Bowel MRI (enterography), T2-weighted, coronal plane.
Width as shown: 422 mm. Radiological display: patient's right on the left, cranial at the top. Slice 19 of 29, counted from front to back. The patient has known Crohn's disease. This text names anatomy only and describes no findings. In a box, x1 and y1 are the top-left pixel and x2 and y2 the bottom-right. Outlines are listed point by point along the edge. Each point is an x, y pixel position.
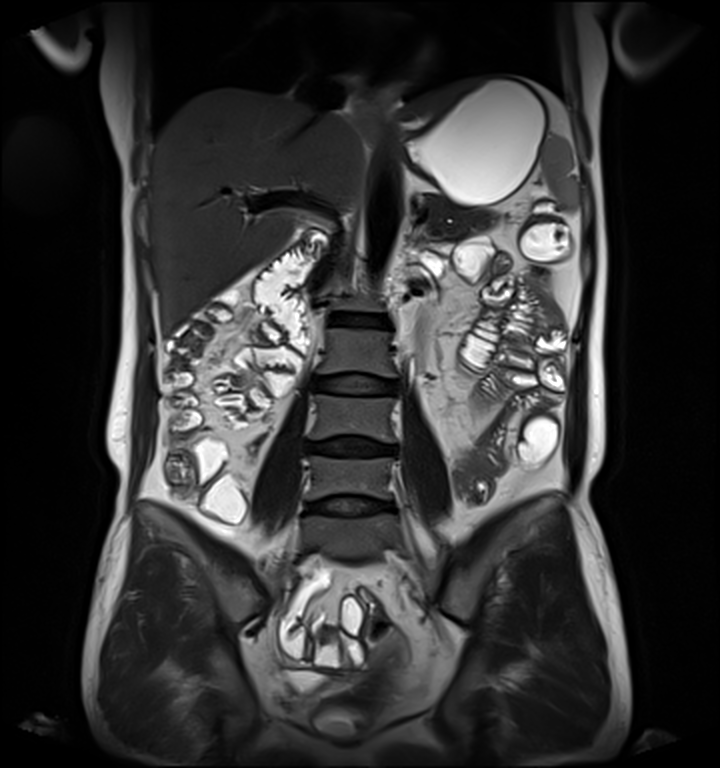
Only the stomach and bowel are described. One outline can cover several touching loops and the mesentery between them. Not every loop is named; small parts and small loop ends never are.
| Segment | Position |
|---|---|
| stomach | box x1=404 y1=76 x2=549 y2=207 |
| duodenum | outline 306,226 327,230 329,243 301,286 311,326 307,334 309,345 302,351 286,341 284,332 273,321 258,313 250,301 250,284; box x1=416 y1=248 x2=449 y2=283 |
| small intestine | box x1=196 y1=468 x2=247 y2=533; outline 264,320 273,322 283,332 285,341 303,352 307,371 287,395 273,402 263,419 234,429 214,405 210,380 240,346 250,341 252,326 255,337 266,341 258,329; box x1=276 y1=568 x2=369 y2=673; outline 474,234 489,236 498,248 509,252 516,272 532,266 549,272 549,289 561,308 567,332 563,352 565,393 557,405 532,409 517,422 505,442 509,465 495,480 493,495 481,505 470,505 462,499 454,481 456,460 474,445 496,413 495,409 482,413 472,407 470,396 480,376 456,367 458,340 480,309 480,286 468,285 450,269 447,257 438,257 428,249 447,252 456,242 |
| ascending colon | outline 190,320 207,322 213,328 211,339 203,342 203,353 185,363 195,370 193,389 199,396 205,425 227,444 229,461 213,483 199,490 199,495 182,497 170,489 162,473 170,417 166,396 172,389 162,372 172,359 166,353 168,340; box x1=206 y1=290 x2=241 y2=323 |
| descending colon | box x1=516 y1=196 x2=573 y2=265; box x1=516 y1=410 x2=559 y2=471 |
| sigmoid colon | outline 360,584 381,600 389,619 403,632 373,651 364,641 368,612 356,595 356,586 |
| rectum | outline 400,634 407,638 411,659 405,667 393,668 387,681 395,684 397,691 363,737 351,745 318,737 308,723 312,710 328,698 363,686 382,663 374,657 374,650 |